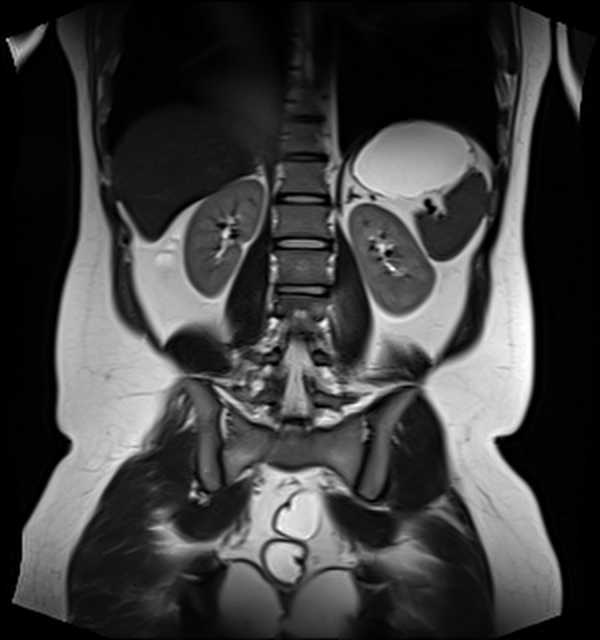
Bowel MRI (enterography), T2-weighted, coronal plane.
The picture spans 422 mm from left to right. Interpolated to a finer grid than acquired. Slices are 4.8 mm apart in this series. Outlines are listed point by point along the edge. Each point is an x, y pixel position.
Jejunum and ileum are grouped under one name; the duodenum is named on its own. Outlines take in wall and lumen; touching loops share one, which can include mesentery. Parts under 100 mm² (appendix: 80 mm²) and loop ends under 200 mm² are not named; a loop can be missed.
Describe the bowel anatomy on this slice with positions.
Seen on this image: the stomach on the left side, the ascending colon on the right side, the sigmoid colon and the rectum.
The stomach occupies outline 408,118 437,120 463,132 475,152 473,165 453,187 411,199 392,199 364,189 350,173 352,156 378,128.
Ascending colon: outline 176,232 179,237 175,240 177,249 173,263 171,265 158,265 156,263 158,252 166,247 168,240.
Sigmoid colon: outline 300,488 307,488 308,490 313,490 316,494 319,494 321,505 298,505 297,503 294,503 290,499 290,496.
The rectum is seen at outline 288,498 298,506 321,506 323,510 319,531 305,542 309,548 305,575 295,587 270,583 258,569 260,546 270,538 280,537 272,529 272,516.